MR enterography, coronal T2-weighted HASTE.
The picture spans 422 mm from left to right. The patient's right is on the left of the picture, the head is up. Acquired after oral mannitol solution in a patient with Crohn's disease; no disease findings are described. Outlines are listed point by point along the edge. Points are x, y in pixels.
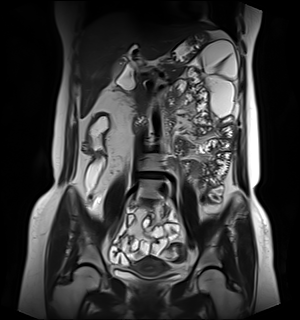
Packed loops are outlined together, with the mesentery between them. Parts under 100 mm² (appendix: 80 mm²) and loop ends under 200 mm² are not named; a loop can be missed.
This slice shows the stomach on the left side, the duodenum on both sides, the small intestine (jejunum and ileum) on both sides, the cecum on the right side, the ascending colon on the right side, the transverse colon on the left side, the descending colon on the left side and the sigmoid colon.
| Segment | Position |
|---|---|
| stomach | outline 198,32 208,33 210,40 213,41 206,45 190,62 181,63 174,61 170,56 171,50 184,39 |
| duodenum | outline 128,62 132,65 134,69 136,86 130,91 123,91 115,84 114,80 122,70 124,65; outline 135,113 144,115 147,119 147,123 141,126 137,131 133,132 131,130 130,121; outline 169,87 172,89 172,93 178,99 179,103 175,106 174,126 168,134 166,134 164,132 164,115 161,110 160,104 164,100 163,96 167,93 167,89 |
| small intestine (jejunum and ileum) | outline 97,151 105,154 107,161 97,186 91,193 87,195 89,200 93,200 97,196 99,196 101,198 100,203 94,209 89,209 84,201 84,171 86,166 91,161 90,157 93,157; outline 129,206 135,208 135,219 127,228 126,233 133,235 139,240 144,239 148,242 154,240 153,238 149,238 144,235 141,226 143,218 149,212 153,212 155,215 152,220 152,224 158,225 165,221 165,219 161,216 161,213 172,211 178,221 180,230 178,236 170,240 158,256 149,254 137,261 132,262 129,266 123,266 121,264 114,264 109,260 108,249 126,216 126,208; outline 189,66 192,66 198,70 204,79 204,83 208,91 208,108 213,122 215,124 219,120 232,115 235,126 231,144 232,153 227,173 221,183 210,186 205,190 199,189 181,170 179,165 181,160 191,159 196,156 193,153 190,153 186,156 180,157 174,152 174,142 178,137 186,139 193,144 199,144 216,135 213,131 199,137 192,133 194,130 192,118 196,113 195,103 193,101 187,105 182,105 173,89 173,85 177,79 186,77 187,67 |
| cecum | outline 86,137 90,137 93,141 100,142 106,147 107,151 105,153 102,153 97,150 93,156 84,154 81,150 81,142 |
| ascending colon | outline 101,111 105,111 111,119 111,124 109,126 110,130 105,135 106,139 104,144 98,140 94,140 90,136 85,136 87,127 94,114 |
| transverse colon | outline 219,39 228,40 234,48 235,54 230,55 221,63 220,72 225,77 233,80 232,82 235,88 235,92 234,107 231,114 220,119 216,119 209,108 209,91 205,83 207,75 193,66 191,61 206,46 |
| descending colon | outline 235,55 237,58 237,73 234,79 231,79 222,74 221,66 227,58 |
| sigmoid colon | outline 173,242 181,243 186,250 186,257 180,263 170,262 160,255 161,252; outline 217,184 224,184 225,192 222,195 223,198 219,211 217,213 210,214 203,210 200,202 200,195 208,188 213,187 |